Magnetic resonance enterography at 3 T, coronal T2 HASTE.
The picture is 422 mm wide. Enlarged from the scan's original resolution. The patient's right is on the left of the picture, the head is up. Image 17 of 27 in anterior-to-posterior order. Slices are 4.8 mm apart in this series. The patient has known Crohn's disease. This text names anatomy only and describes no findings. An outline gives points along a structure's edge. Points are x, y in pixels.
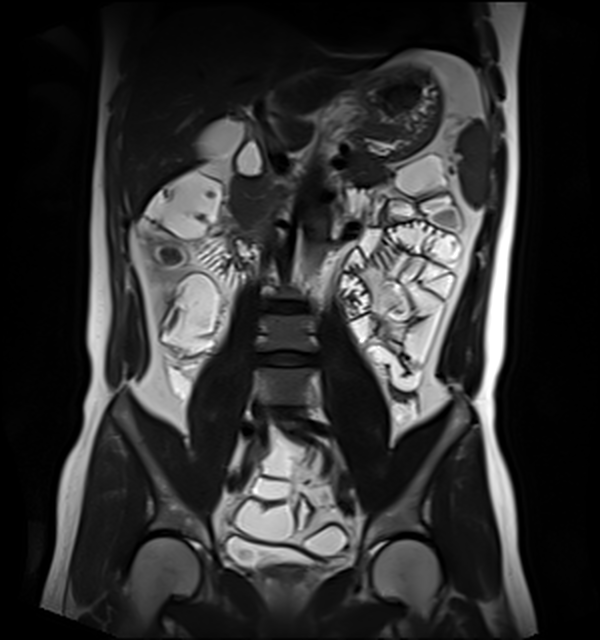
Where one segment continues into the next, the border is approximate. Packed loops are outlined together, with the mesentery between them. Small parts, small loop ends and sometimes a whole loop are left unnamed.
This slice shows the stomach on the left side, the duodenum, the small bowel on both sides, the cecum on the right side, the ascending colon on the right side, the descending colon on the left side and the sigmoid colon on both sides.
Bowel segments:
- Stomach: outline 408,64 427,68 437,80 443,92 441,125 435,137 417,153 401,161 380,161 358,149 348,139 348,134 356,128 363,128 368,119 368,108 360,99 360,88 370,76 386,68
- Duodenum: outline 222,216 233,220 246,238 259,242 261,246 261,261 251,275 240,271 232,261 232,254 222,233; outline 246,138 255,138 261,144 265,156 265,171 259,177 251,179 240,177 232,171 232,156
- Small bowel: outline 208,238 217,238 227,246 235,269 245,276 243,283 224,285 200,265 196,254 202,242; outline 348,184 365,184 388,196 409,198 415,204 415,211 426,222 455,234 461,242 461,255 453,268 455,287 445,302 445,315 435,345 423,366 423,377 415,391 398,391 392,387 378,368 360,353 338,297 342,260 364,235 362,224 355,219 346,221 342,213 342,190, not counting the area inside outline 368,266 379,270 384,276 389,276 379,287 393,290 399,305 388,305 377,313 372,309 372,292 360,275
- Cecum: outline 168,352 180,358 199,356 201,360 195,369 187,372 191,378 191,391 185,399 180,399 170,389 162,365
- Ascending colon: outline 190,170 207,172 223,180 227,184 227,199 219,221 211,226 209,233 185,244 187,261 183,267 166,269 152,259 148,244 136,233 136,222 158,188; outline 188,270 205,272 219,284 221,311 211,336 211,351 195,357 180,357 160,343 158,322 178,282
- Descending colon: outline 386,380 398,392 415,392 419,388 419,417 413,423 402,425 394,419 394,404 388,397; outline 430,152 443,158 449,189 463,214 463,227 455,233 426,221 416,211 414,200 392,185 392,174 402,162
- Sigmoid colon: outline 276,448 287,452 295,466 295,489 285,503 295,508 298,505 296,492 301,492 315,502 317,513 307,529 296,531 279,543 242,539 232,531 230,516 242,500 250,497 250,482 260,471 262,458; outline 326,522 339,522 347,530 349,547 337,557 322,561 310,557 304,551 302,540